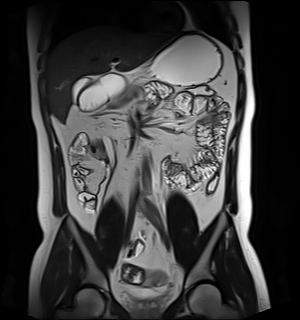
Coronal T2-weighted single-shot (HASTE) MR enterography.
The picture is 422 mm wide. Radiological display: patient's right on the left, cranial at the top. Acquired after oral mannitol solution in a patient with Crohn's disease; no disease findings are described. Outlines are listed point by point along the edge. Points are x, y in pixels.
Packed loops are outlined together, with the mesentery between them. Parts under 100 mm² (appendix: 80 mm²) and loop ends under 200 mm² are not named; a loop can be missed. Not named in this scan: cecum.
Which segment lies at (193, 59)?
Stomach.
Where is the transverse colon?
Outline 201,85 208,85 211,88 215,89 217,92 214,95 196,95 186,90 187,88 195,88.
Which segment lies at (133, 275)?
Sigmoid colon.
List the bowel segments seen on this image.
Seen on this image: the stomach on both sides of the midline, the duodenum, the small intestine (jejunum and ileum) on both sides of the midline, the ascending colon to the right of the midline, the transverse colon to the left of the midline, the descending colon to the left of the midline and the sigmoid colon on both sides of the midline.